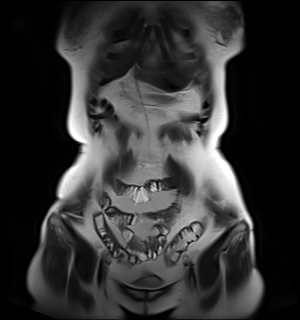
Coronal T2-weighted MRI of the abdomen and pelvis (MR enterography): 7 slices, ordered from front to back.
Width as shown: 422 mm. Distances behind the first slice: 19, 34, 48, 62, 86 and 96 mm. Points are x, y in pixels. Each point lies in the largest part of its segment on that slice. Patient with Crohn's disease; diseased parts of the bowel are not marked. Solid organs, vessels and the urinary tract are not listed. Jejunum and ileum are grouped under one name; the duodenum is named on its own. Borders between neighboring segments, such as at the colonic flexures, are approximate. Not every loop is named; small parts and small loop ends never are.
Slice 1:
Stomach (178, 80), small intestine (145, 198), transverse colon (109, 112), sigmoid colon (179, 243).
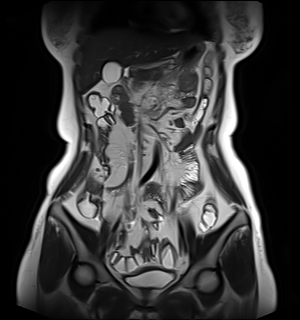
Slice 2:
Stomach (172, 67), duodenum (125, 78), small intestine (192, 175), appendix (100, 213), cecum (87, 208), ascending colon (91, 184), transverse colon (199, 113), sigmoid colon (210, 215).
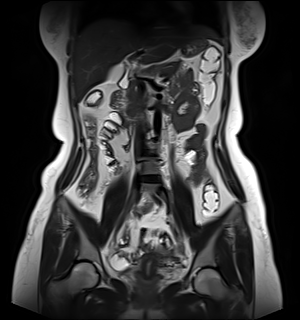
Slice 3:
Stomach (194, 48), duodenum (123, 83), small intestine (189, 155), cecum (83, 193), ascending colon (90, 178), transverse colon (210, 63), descending colon (209, 185), sigmoid colon (211, 204).
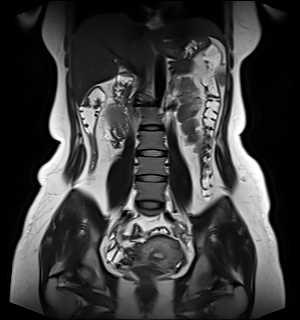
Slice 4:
Stomach (184, 48), duodenum (122, 79), small intestine (198, 102), ascending colon (89, 116), transverse colon (97, 95), descending colon (210, 114), sigmoid colon (137, 233).
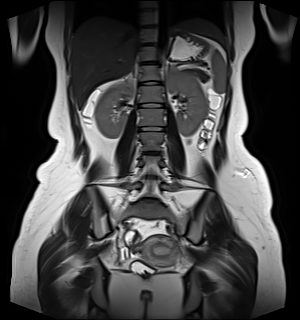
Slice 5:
Stomach (185, 47), small intestine (124, 252), ascending colon (87, 113), transverse colon (94, 96), descending colon (205, 135), sigmoid colon (130, 237), rectum (138, 267).
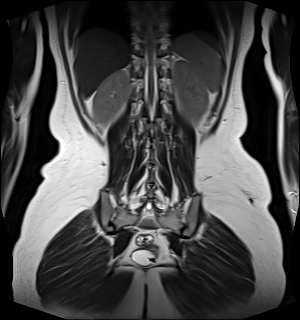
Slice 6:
Sigmoid colon (141, 240), rectum (145, 256).
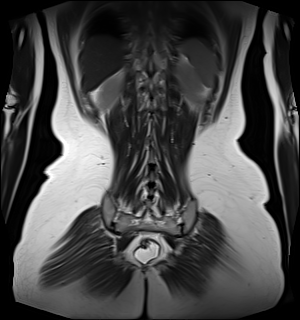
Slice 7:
Rectum (150, 249).
Course from stomach to rectum: stomach on slices 1, 2, 3, 4 and 5; duodenum on slices 2, 3 and 4; small intestine on slices 1, 2, 3, 4 and 5; appendix on slice 2; cecum on slices 2 and 3; ascending colon on slices 2, 3, 4 and 5; transverse colon on slices 1, 2, 3, 4 and 5; descending colon on slices 3, 4 and 5; sigmoid colon on slices 1, 2, 3, 4, 5 and 6; rectum on slices 5, 6 and 7.